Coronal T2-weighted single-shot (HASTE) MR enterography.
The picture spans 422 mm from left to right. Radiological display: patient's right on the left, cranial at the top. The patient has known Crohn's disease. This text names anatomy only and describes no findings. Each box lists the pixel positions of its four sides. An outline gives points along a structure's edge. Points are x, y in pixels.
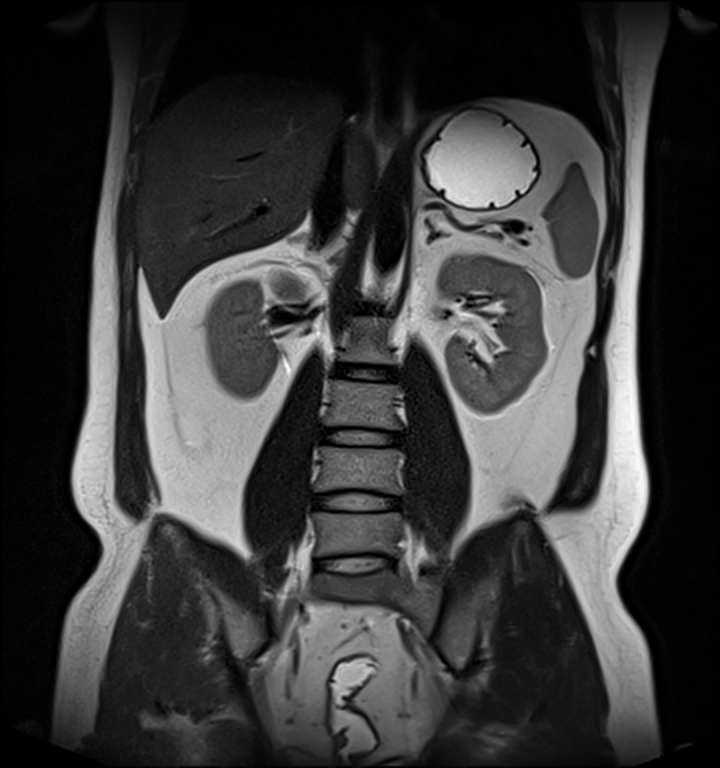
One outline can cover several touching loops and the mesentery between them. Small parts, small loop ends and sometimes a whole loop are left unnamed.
The stomach is seen at box left=420, top=106, right=541, bottom=211.
The sigmoid colon lies at box left=328, top=652, right=377, bottom=687.
The rectum occupies box left=324, top=678, right=381, bottom=763.